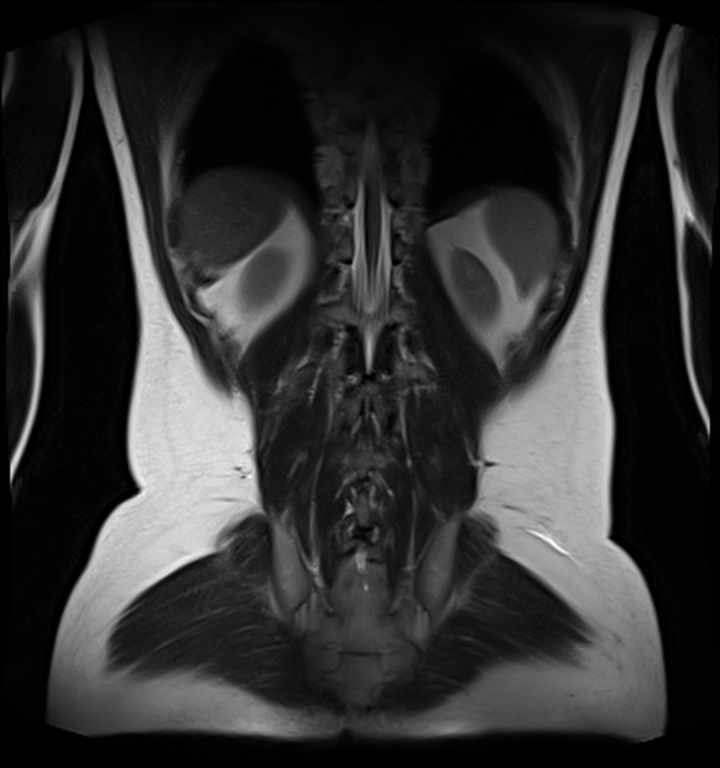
Coronal T2-weighted MRI of the abdomen and pelvis (MR enterography).
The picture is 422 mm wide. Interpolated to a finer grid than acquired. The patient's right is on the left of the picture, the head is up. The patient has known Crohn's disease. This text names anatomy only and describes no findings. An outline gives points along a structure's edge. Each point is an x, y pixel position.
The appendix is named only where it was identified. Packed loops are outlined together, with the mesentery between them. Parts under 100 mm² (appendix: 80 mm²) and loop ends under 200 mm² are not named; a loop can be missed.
No stomach, small bowel, colon or rectum is identified on this slice.